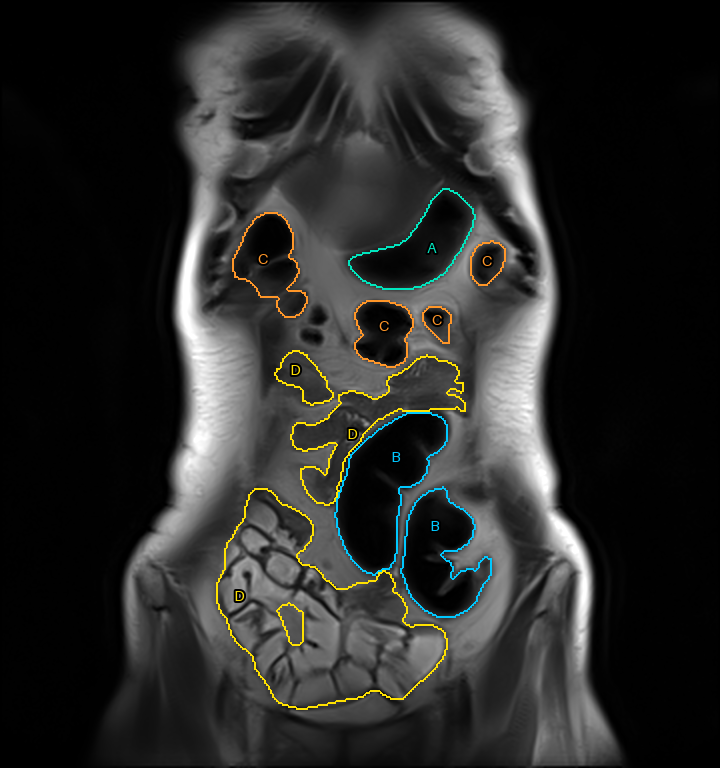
Coronal T2-weighted MRI of the abdomen and pelvis (MR enterography), with regions outlined and lettered.
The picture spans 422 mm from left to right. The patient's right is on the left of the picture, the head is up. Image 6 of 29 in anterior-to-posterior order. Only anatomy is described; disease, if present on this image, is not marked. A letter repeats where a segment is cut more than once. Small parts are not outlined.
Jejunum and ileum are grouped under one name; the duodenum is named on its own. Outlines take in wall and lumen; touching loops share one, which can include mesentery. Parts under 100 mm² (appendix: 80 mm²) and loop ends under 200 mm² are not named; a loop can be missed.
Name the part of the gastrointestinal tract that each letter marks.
A: stomach
B: sigmoid colon
C: transverse colon
D: small intestine